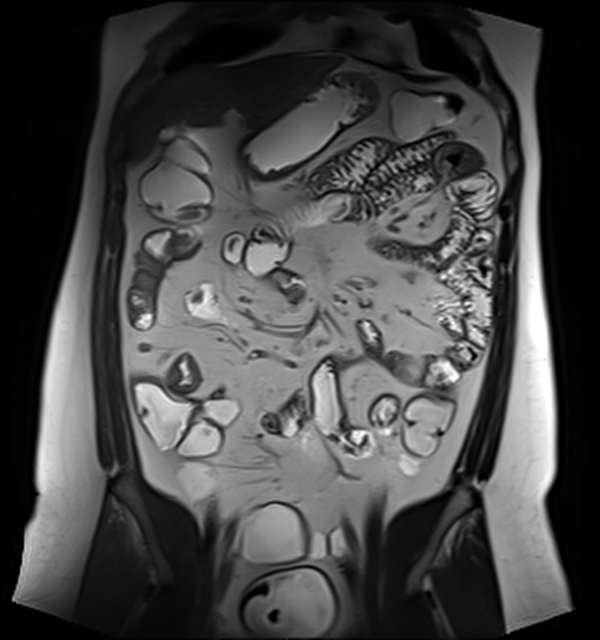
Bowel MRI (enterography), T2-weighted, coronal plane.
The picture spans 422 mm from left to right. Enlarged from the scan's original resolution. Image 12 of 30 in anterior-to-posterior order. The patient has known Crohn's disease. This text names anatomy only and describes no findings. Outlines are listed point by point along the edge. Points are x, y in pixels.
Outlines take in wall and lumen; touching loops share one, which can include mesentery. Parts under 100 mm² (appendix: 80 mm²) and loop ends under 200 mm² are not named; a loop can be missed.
The slice passes through the stomach on both sides, the small bowel on both sides, the cecum on the right side, the ascending colon on the right side, the transverse colon on both sides, the descending colon on the left side and the sigmoid colon on both sides.
The stomach is seen at outline 340,70 361,72 377,84 381,94 377,109 342,131 325,151 291,175 277,181 258,181 250,177 236,159 236,144 240,138 291,108 328,74.
The small bowel appears in 6 parts: outline 158,228 191,228 199,236 201,247 193,257 174,261 165,270 157,294 157,319 151,329 138,331 128,323 126,292 136,269 134,254 140,249 142,238; outline 182,352 189,352 195,358 203,378 201,385 189,397 170,393 164,383 166,370; outline 200,282 213,284 223,316 221,323 204,323 184,309 184,294; outline 272,218 285,220 291,228 293,247 283,267 305,280 305,297 297,305 292,305 267,279 256,279 241,265 228,265 220,257 220,244 226,234 249,234 256,224; outline 328,354 355,360 339,372 341,399 352,426 368,427 368,408 380,394 395,394 399,398 393,433 380,437 375,453 367,459 344,459 340,463 330,455 317,433 309,447 302,447 297,437 272,435 260,425 262,412 273,412 296,390 308,389 310,372; outline 432,130 453,130 460,142 477,148 485,160 485,169 495,176 499,191 493,214 495,239 491,251 495,260 495,281 489,343 481,361 468,369 453,387 426,389 398,381 387,369 366,357 356,331 356,320 371,320 379,328 386,350 409,354 418,362 422,356 441,354 452,345 452,338 436,319 434,302 438,298 451,298 454,294 438,283 431,271 415,263 384,259 368,245 376,236 397,238 412,244 431,244 437,240 450,223 450,202 442,190 438,187 427,193 406,195 379,215 357,223 326,221 315,227 300,225 294,219 294,210 308,199 306,180 310,172 356,140 381,136 392,142 411,142.
The cecum occupies outline 150,380 159,382 172,396 193,398 197,402 195,417 177,451 160,451 138,423 132,405 132,390.
Ascending colon: outline 136,374 143,374 144,376 149,376 151,379 136,385 130,391 130,378.
Transverse colon, 2 separate parts: outline 188,132 201,138 209,156 213,201 211,215 203,223 178,227 158,221 148,213 138,195 138,180 158,161 164,146 172,138; outline 400,88 428,94 453,92 465,100 465,107 453,121 448,121 411,141 402,141 390,127 388,109 390,94.
The descending colon is seen at outline 424,392 443,392 455,400 457,407 451,425 439,438 437,449 419,460 415,473 406,475 398,465 402,456 412,457 404,445 402,410 408,398.
Sigmoid colon, 2 separate parts: outline 218,396 237,400 243,409 225,432 225,447 207,460 215,474 217,491 201,501 192,501 182,495 176,481 178,452 198,410; outline 272,500 295,506 305,516 312,534 325,534 336,526 343,528 349,551 339,559 310,555 303,561 287,565 250,565 238,553 238,522 254,506.